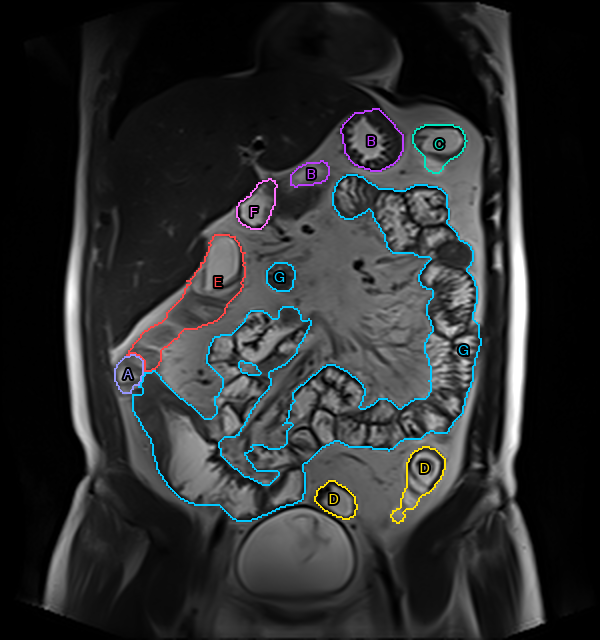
Coronal T2-weighted single-shot (HASTE) MR enterography, with regions outlined and lettered.
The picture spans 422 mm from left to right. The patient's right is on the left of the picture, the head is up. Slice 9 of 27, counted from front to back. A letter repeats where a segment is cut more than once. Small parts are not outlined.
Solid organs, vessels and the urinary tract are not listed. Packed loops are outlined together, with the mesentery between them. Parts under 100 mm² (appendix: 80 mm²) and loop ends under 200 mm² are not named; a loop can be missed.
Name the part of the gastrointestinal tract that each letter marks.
A: cecum
B: stomach
C: transverse colon
D: sigmoid colon
E: ascending colon
F: duodenum
G: jejunum/ileum